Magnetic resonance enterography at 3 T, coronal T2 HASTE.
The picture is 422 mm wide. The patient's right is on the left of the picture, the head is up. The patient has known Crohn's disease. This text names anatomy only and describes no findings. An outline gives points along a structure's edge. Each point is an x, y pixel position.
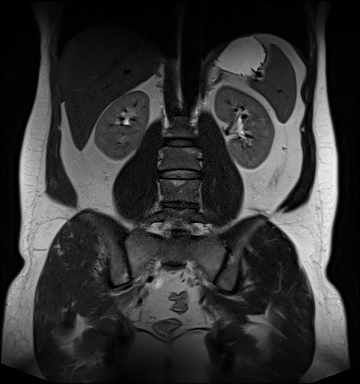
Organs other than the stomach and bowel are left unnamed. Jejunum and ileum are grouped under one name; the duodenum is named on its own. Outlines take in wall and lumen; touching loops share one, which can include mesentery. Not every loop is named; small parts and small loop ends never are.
The slice passes through the stomach on the patient's left, the sigmoid colon and the rectum.
Stomach: outline (246, 35) (254, 36) (265, 47) (267, 56) (261, 68) (250, 76) (243, 76) (217, 67) (214, 62) (223, 48) (231, 40).
The sigmoid colon occupies outline (182, 291) (186, 291) (187, 293) (186, 300) (175, 300) (169, 298) (171, 293) (179, 293).
The rectum lies in 2 separate regions: outline (168, 318) (176, 318) (182, 324) (169, 337) (165, 338) (152, 329) (152, 325) (159, 320); outline (169, 299) (175, 301) (184, 300) (188, 307) (187, 310) (183, 313) (177, 313) (172, 311) (170, 308) (175, 302).